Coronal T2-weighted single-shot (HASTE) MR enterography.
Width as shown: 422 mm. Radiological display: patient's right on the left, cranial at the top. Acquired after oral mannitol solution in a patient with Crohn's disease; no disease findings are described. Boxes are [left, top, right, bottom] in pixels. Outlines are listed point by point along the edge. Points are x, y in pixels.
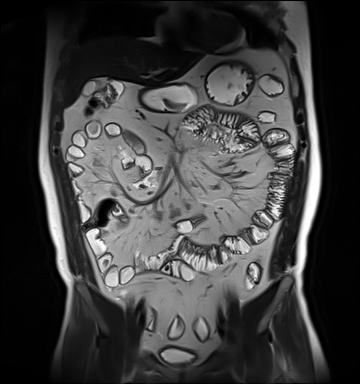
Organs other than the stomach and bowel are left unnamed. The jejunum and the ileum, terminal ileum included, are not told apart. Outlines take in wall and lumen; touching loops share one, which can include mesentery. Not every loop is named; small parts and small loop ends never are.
The slice passes through the stomach on both sides of the midline, the small intestine on both sides of the midline, the transverse colon on both sides of the midline and the sigmoid colon on both sides of the midline.
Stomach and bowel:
- Stomach: box [137, 82, 197, 113]; box [204, 60, 255, 106]
- Small intestine: outline 204,104 209,104 221,110 246,114 257,124 262,134 268,129 276,127 283,128 289,133 290,141 295,150 295,161 292,182 286,194 285,209 282,217 271,226 268,237 261,243 254,245 248,253 235,255 227,263 209,273 197,273 190,281 185,281 158,271 146,271 136,274 123,285 109,288 103,281 95,256 86,240 79,217 75,190 67,169 65,153 67,147 71,144 72,134 77,130 83,130 89,121 98,121 102,126 109,122 115,122 124,130 129,130 136,134 144,142 146,153 153,162 154,175 157,178 159,185 151,193 148,193 147,190 136,189 132,185 133,182 139,178 139,173 135,167 128,170 124,170 121,167 118,146 124,147 126,145 120,137 109,138 103,131 99,137 87,141 83,149 85,155 76,161 84,169 83,172 74,179 75,184 81,191 80,198 82,201 93,211 100,200 112,197 119,202 129,218 127,224 122,226 117,219 111,216 107,224 100,228 100,236 107,246 107,251 111,253 113,257 112,263 120,269 126,265 133,264 134,256 137,252 147,257 165,250 178,234 173,225 181,219 190,218 199,214 204,215 205,219 187,235 198,244 217,245 222,235 236,235 240,229 248,227 251,224 253,213 265,206 269,184 266,175 274,169 274,161 262,144 258,144 245,153 221,151 215,144 194,139 189,132 182,129 182,119
- Transverse colon: outline 111,82 119,82 123,85 124,89 121,94 108,107 97,108 92,114 88,115 88,112 85,111 85,108 92,93; box [257, 110, 276, 124]; box [258, 73, 284, 97]
- Sigmoid colon: box [147, 307, 156, 330]; box [167, 315, 185, 340]; box [192, 317, 210, 342]; box [244, 260, 263, 290]